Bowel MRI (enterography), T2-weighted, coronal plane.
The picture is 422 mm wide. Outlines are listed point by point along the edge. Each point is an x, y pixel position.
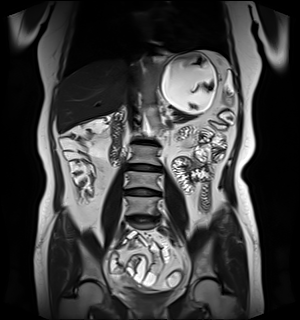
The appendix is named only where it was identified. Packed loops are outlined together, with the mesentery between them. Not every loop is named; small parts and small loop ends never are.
This slice shows the stomach, the duodenum on the patient's right, the small intestine (jejunum and ileum) on both sides of the midline, the ascending colon on the patient's right, the transverse colon on the patient's right, the descending colon on the patient's left and the sigmoid colon on the patient's left.
{"stomach": "outline 192,50 206,54 218,73 218,89 215,95 215,100 208,110 197,115 182,113 178,109 171,106 165,100 159,89 160,76 164,65 174,56 187,53", "duodenum": "outline 122,108 125,109 125,112 122,120 122,127 124,132 121,139 121,145 126,150 127,154 121,160 119,165 113,166 109,162 108,158 108,150 111,144 109,123 115,112", "small intestine (jejunum and ileum)": "outline 132,230 137,231 144,237 152,239 159,244 165,242 169,248 170,257 168,262 164,265 156,281 149,287 139,285 126,274 119,276 112,275 108,269 108,260 113,251 116,251 119,254 118,260 124,266 128,259 133,254 137,253 144,254 149,265 152,262 152,255 146,246 143,245 129,249 127,244 122,244 122,240; outline 208,124 220,130 225,136 227,147 223,159 213,164 213,177 209,187 210,207 208,209 204,209 200,205 200,193 203,188 203,182 200,183 197,182 194,190 191,193 186,193 180,187 172,171 171,163 177,156 183,155 191,157 193,153 194,142 190,137 180,141 177,141 174,138 174,135 178,129 186,125 191,125 200,129", "ascending colon": "outline 101,116 110,117 110,120 106,123 108,127 100,134 94,134 88,138 90,141 86,140 84,142 84,146 88,149 87,153 90,156 90,160 95,167 95,179 93,182 94,194 89,199 87,204 79,204 76,201 76,198 78,196 77,188 73,183 68,162 63,156 58,139 59,137 65,136 78,124 83,124 93,118", "transverse colon": "outline 105,136 109,137 110,139 106,148 105,157 101,158 92,154 89,154 89,149 85,146 85,142 91,142 95,138 100,139", "descending colon": "outline 199,196 199,205 204,210 208,210 211,206 210,210 206,214 202,214 198,210 198,200 199,199; outline 225,108 230,109 234,113 234,123 229,126 226,130 221,130 214,126 209,121 209,119 213,119 220,123 220,119 217,117 217,114; outline 228,68 233,72 234,90 233,103 229,106 222,102 223,85 228,74 226,72", "sigmoid colon": "outline 175,269 180,269 182,271 183,278 177,286 171,288 166,285 165,278 171,271"}